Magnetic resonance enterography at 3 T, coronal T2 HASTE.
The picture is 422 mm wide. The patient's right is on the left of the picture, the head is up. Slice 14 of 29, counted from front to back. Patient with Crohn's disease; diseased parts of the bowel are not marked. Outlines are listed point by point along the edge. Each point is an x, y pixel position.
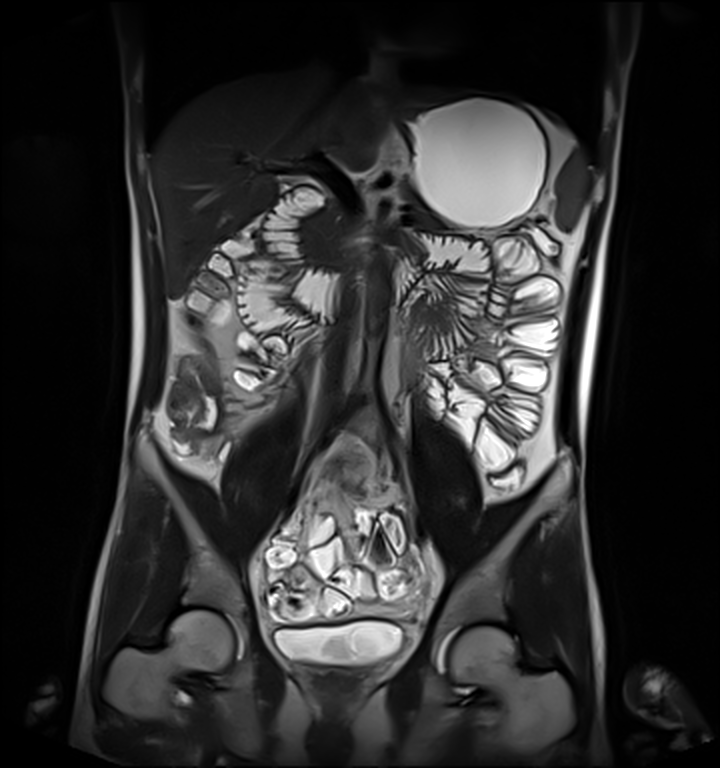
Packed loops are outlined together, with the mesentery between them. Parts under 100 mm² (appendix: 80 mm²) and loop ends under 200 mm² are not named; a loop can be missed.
This slice shows the stomach to the left of the midline, the duodenum on both sides of the midline, the small intestine on both sides of the midline, the cecum to the right of the midline, the ascending colon to the right of the midline, the transverse colon to the left of the midline, the descending colon to the left of the midline and the sigmoid colon.
The stomach occupies outline (468, 94) (499, 96) (529, 108) (549, 140) (549, 171) (533, 209) (505, 227) (483, 233) (450, 229) (422, 205) (408, 179) (408, 148) (400, 131) (402, 118) (416, 110).
The duodenum appears in 2 parts: outline (302, 182) (315, 184) (327, 198) (325, 207) (306, 217) (299, 226) (305, 259) (310, 264) (341, 270) (349, 278) (341, 294) (337, 321) (331, 327) (316, 325) (292, 305) (284, 274) (260, 255) (258, 247) (258, 218) (284, 190); outline (408, 230) (447, 234) (447, 265) (424, 273) (409, 293) (398, 301) (392, 281) (394, 250) (406, 243).
The small intestine lies in 3 separate regions: outline (254, 252) (267, 258) (283, 276) (283, 285) (271, 294) (271, 299) (291, 306) (300, 318) (317, 328) (317, 333) (297, 352) (277, 383) (246, 393) (230, 377) (238, 363) (234, 340) (242, 329) (236, 313) (238, 268) (234, 262); outline (356, 506) (376, 512) (390, 506) (401, 510) (409, 539) (419, 548) (423, 562) (415, 589) (393, 603) (358, 601) (349, 613) (335, 619) (274, 621) (264, 603) (264, 550) (270, 536) (292, 512) (301, 512) (303, 529) (297, 549) (303, 556) (314, 516) (331, 514) (347, 545) (355, 548) (358, 536) (352, 525) (352, 510); outline (448, 234) (471, 234) (488, 242) (502, 236) (525, 236) (541, 256) (541, 271) (561, 284) (561, 303) (557, 308) (559, 345) (549, 358) (549, 383) (541, 392) (539, 429) (517, 446) (517, 455) (507, 467) (487, 473) (458, 434) (428, 409) (420, 385) (424, 362) (418, 346) (408, 337) (408, 322) (400, 313) (400, 302) (420, 278) (448, 265).
The cecum lies at outline (180, 360) (195, 366) (204, 392) (221, 394) (223, 400) (219, 431) (193, 455) (178, 455) (174, 451) (166, 415) (166, 400).
The ascending colon is seen at outline (252, 220) (257, 220) (255, 229) (259, 232) (259, 249) (233, 262) (235, 275) (229, 282) (229, 293) (221, 294) (227, 304) (227, 321) (218, 327) (208, 323) (207, 319) (203, 320) (203, 335) (213, 346) (215, 363) (223, 382) (223, 393) (212, 395) (204, 391) (196, 366) (180, 359) (196, 351) (192, 330) (182, 317) (184, 294) (212, 250).
The transverse colon occupies outline (520, 224) (541, 226) (561, 242) (561, 247) (546, 257) (525, 233) (508, 233).
The descending colon lies at outline (516, 458) (525, 460) (523, 483) (511, 491) (494, 489) (486, 478) (513, 466).
The sigmoid colon occupies outline (338, 454) (367, 458) (367, 475) (359, 486) (367, 494) (365, 501) (356, 503) (346, 497) (339, 481) (322, 479) (322, 468).